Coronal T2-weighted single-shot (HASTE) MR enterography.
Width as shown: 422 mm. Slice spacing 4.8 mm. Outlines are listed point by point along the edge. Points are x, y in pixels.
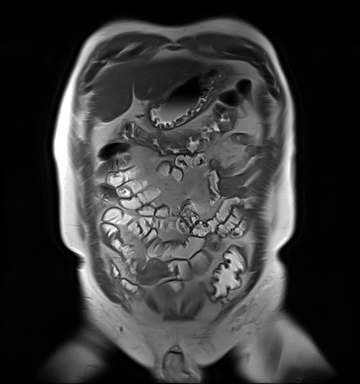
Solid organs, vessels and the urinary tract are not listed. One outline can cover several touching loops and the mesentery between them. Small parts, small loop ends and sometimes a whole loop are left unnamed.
The slice passes through the stomach on both sides of the midline, the small bowel on both sides of the midline, the transverse colon on both sides of the midline and the sigmoid colon on the patient's left.
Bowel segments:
- Stomach: outline 213,68 217,68 220,72 220,81 215,88 209,103 197,116 171,129 155,127 148,122 147,114 153,103 166,97 179,84
- Small bowel: outline 118,142 129,143 127,150 131,157 127,162 135,165 135,172 144,177 146,186 160,189 159,196 150,202 154,206 164,204 170,211 177,214 182,202 190,200 195,205 204,208 202,212 195,214 201,222 210,219 223,200 229,198 222,196 215,203 210,205 209,178 205,175 205,173 211,169 210,159 215,158 219,167 223,170 228,168 233,162 238,161 249,145 256,145 263,151 262,153 253,156 250,159 249,156 245,163 231,175 234,176 243,172 259,157 263,159 261,167 254,170 240,185 246,189 250,184 253,185 251,193 245,197 238,198 242,202 244,212 248,218 246,232 237,238 226,235 221,242 221,247 214,251 203,245 201,249 211,256 211,263 205,271 194,273 190,279 183,281 176,292 167,282 164,282 153,286 139,284 138,294 131,293 121,283 120,278 121,276 134,282 132,275 121,256 115,250 106,246 102,240 101,215 108,208 115,207 125,214 139,216 134,208 124,208 117,200 115,204 106,204 97,193 97,186 104,183 106,178 104,174 99,175 95,169 96,165 100,161 98,149 101,146, excluding the area inside outline 123,225 125,225 129,232 136,239 140,239 144,245 145,261 139,268 139,261 133,249 133,245 121,238 121,230 119,226 and outline 161,227 163,227 169,233 176,230 185,237 182,241 173,238 163,240 158,236 158,231; outline 201,150 207,153 208,156 206,164 198,167 190,166 183,169 180,180 176,181 171,174 163,176 157,170 160,162 162,161 167,162 168,160 172,163 177,155 188,157
- Transverse colon: outline 242,78 250,78 254,82 251,102 243,100 247,113 240,116 227,133 216,134 211,140 202,144 198,150 191,155 159,155 152,149 132,142 108,141 109,139 118,136 125,120 126,123 133,121 143,127 160,129 166,133 178,132 189,128 197,131 212,119 213,108 219,94 230,89
- Sigmoid colon: outline 230,244 245,247 247,270 245,274 241,276 242,283 240,286 230,290 227,297 222,297 220,300 211,302 208,299 208,296 213,292 211,273 221,261 221,254